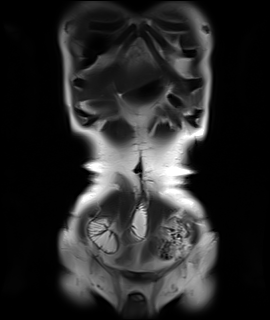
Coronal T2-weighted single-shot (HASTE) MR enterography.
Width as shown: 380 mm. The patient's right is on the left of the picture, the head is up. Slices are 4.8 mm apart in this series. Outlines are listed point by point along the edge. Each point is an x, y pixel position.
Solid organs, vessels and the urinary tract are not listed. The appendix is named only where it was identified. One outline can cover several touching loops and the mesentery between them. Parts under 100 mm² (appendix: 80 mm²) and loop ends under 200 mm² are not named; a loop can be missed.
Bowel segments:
- Stomach: outline (154, 81) (158, 81) (161, 84) (161, 90) (156, 95) (145, 101) (140, 101) (133, 97) (132, 94) (134, 91)
- Small intestine: outline (98, 214) (106, 216) (111, 220) (108, 229) (116, 234) (118, 240) (118, 248) (113, 253) (106, 253) (101, 250) (88, 236) (87, 225) (89, 221); outline (141, 200) (145, 200) (146, 202) (147, 232) (143, 239) (135, 240) (129, 233) (129, 228) (132, 214)
- Transverse colon: outline (169, 94) (173, 94) (178, 97) (182, 102) (182, 106) (173, 106) (167, 98)
- Sigmoid colon: outline (174, 218) (188, 223) (189, 234) (178, 244) (175, 257) (167, 261) (165, 258) (161, 259) (159, 257) (158, 250) (160, 244) (166, 237) (164, 234) (164, 228) (169, 220)